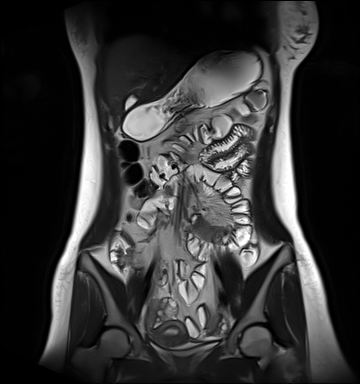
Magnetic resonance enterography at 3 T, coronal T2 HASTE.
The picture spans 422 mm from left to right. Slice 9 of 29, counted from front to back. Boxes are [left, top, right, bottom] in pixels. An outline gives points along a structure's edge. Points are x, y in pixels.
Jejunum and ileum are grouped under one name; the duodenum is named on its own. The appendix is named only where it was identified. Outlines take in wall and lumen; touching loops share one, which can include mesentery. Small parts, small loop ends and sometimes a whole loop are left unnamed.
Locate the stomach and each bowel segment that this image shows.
Seen on this image: the stomach on both sides of the midline, the small intestine on both sides of the midline, the cecum on the patient's right, the transverse colon on both sides of the midline, the descending colon on the patient's left and the sigmoid colon.
The stomach is seen at outline 235,49 253,50 260,56 263,62 262,75 248,92 216,107 196,109 180,117 164,131 147,141 137,141 126,136 121,131 122,117 133,105 165,95 187,69 207,55 218,51.
Small intestine, 5 separate parts: outline 134,244 135,245 136,261 133,268 129,272 129,267 126,265 125,255 127,250 132,248; outline 236,123 245,124 256,132 255,138 250,141 253,148 251,172 248,177 238,184 242,195 249,200 251,206 250,241 239,250 228,250 213,255 207,263 205,283 199,292 197,299 190,304 186,304 177,289 179,279 174,268 174,261 182,259 186,263 183,277 187,279 199,262 186,248 186,233 187,231 191,231 195,236 202,237 188,221 188,218 194,213 199,213 211,226 225,227 232,223 230,206 223,201 218,192 207,196 200,183 185,177 180,182 174,208 166,223 163,223 162,218 160,217 155,229 149,231 138,226 135,219 144,201 161,193 163,189 161,188 172,176 179,172 183,166 181,157 187,164 196,163 199,152 212,142 225,138; outline 154,299 157,300 158,306 152,321 153,327 148,330 145,327 145,319 151,302; box [158, 274, 171, 297]; outline 186,316 189,316 201,329 206,329 206,333 205,334 203,332 197,338 189,337 183,325 183,320.
The cecum occupies box [108, 230, 133, 274].
Transverse colon: outline 256,88 264,88 268,92 268,101 264,108 245,117 236,117 229,133 225,137 214,140 209,144 204,144 199,141 195,142 184,152 179,153 182,166 178,172 172,175 164,185 158,188 152,195 145,198 138,209 131,205 132,188 123,181 123,171 118,153 118,145 122,140 129,140 137,144 139,148 137,162 141,165 143,177 148,180 149,169 153,158 160,153 170,151 171,144 177,140 178,136 184,134 194,125 200,123 207,125 210,118 220,112 230,113 232,105 236,100.
The descending colon occupies outline 252,219 252,226 253,227 253,233 254,234 255,233 256,233 257,234 258,234 258,235 259,236 258,241 259,242 259,245 260,246 260,249 253,249 252,250 240,250 245,245 246,245 249,242 251,241 251,233 252,232.
Sigmoid colon, 2 separate parts: box [196, 303, 210, 329]; box [239, 250, 260, 269].